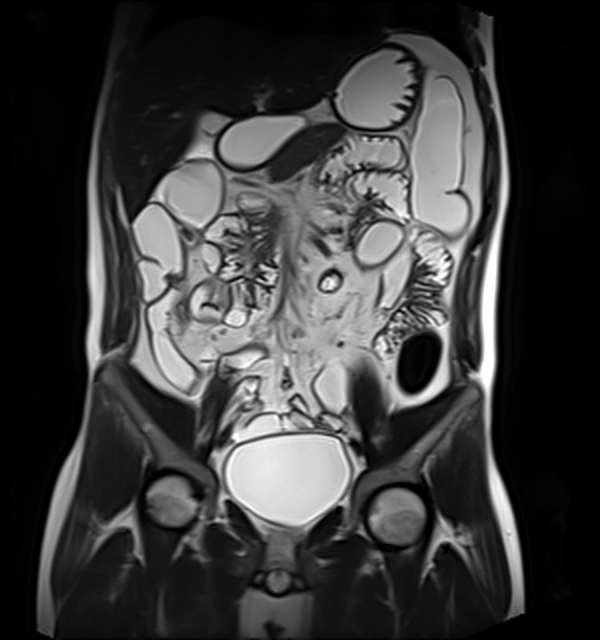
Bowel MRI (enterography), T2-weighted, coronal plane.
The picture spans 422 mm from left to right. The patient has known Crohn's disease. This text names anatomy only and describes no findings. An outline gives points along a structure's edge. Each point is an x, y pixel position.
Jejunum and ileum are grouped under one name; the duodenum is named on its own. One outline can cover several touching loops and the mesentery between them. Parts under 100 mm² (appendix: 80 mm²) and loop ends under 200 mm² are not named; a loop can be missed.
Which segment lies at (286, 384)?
Small bowel.
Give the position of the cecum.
Outline 138,254 148,262 159,264 167,270 167,287 147,307 143,299 138,299 142,283 136,267.
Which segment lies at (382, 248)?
Sigmoid colon.
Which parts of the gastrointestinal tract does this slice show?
Seen on this image: the stomach on both sides of the midline, the small bowel on both sides of the midline, the cecum to the right of the midline, the ascending colon to the right of the midline, the transverse colon to the left of the midline, the descending colon to the left of the midline and the sigmoid colon.